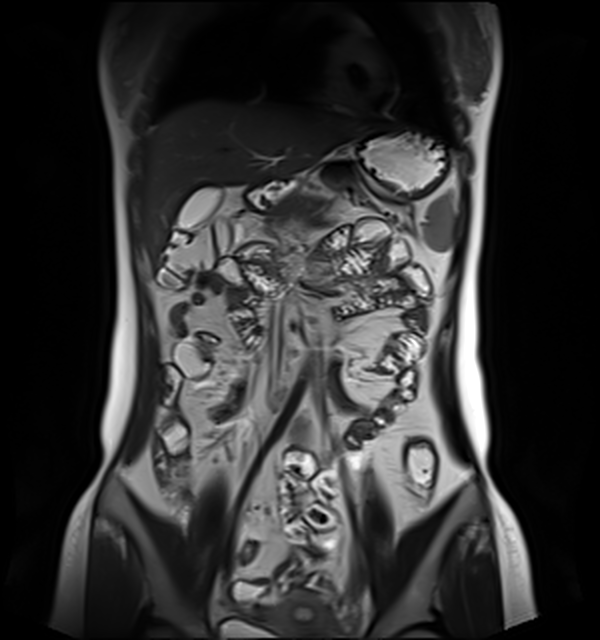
Bowel MRI (enterography), T2-weighted, coronal plane.
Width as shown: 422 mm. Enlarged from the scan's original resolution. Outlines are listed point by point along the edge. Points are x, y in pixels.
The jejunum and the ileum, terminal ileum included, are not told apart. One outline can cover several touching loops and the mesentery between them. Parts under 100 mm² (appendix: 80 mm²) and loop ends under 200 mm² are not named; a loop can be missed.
This slice shows the stomach on both sides of the midline, the duodenum, the small intestine (jejunum and ileum) on both sides of the midline, the cecum to the right of the midline, the ascending colon to the right of the midline, the transverse colon on both sides of the midline, the descending colon to the left of the midline and the sigmoid colon.
The stomach lies in 2 separate regions: outline 286,176 297,176 301,180 301,187 295,193 290,193 263,215 246,207 242,199 246,188 265,182 268,178; outline 402,130 423,130 433,134 449,152 447,177 431,193 419,199 406,199 390,193 356,161 356,148 362,140.
The duodenum lies at outline 338,222 351,226 347,243 335,255 328,257 327,261 320,263 314,259 312,248 320,236.
Small intestine (jejunum and ileum), 6 separate parts: outline 252,240 273,244 271,265 279,268 293,285 279,299 264,299 257,310 259,323 265,328 265,339 255,351 244,349 226,315 223,295 214,295 206,289 203,292 205,303 189,308 185,316 189,335 207,330 219,336 221,343 213,354 215,363 209,377 201,383 186,379 181,386 177,409 191,428 189,453 176,451 172,455 166,438 156,433 172,413 162,405 162,398 168,391 164,383 164,364 170,361 170,348 176,341 170,335 168,310 174,304 190,299 198,289 198,274 215,270 222,258 231,256 242,244; outline 236,382 243,384 241,409 229,421 216,425 208,417 208,408 221,404 232,384; outline 290,550 295,550 301,556 301,585 295,591 282,595 270,585 259,603 240,603 228,595 228,584 234,580 265,578 271,584 270,570; outline 250,534 261,542 263,555 251,563 238,563 236,556 244,540 250,539; outline 288,446 313,452 322,466 337,464 339,468 341,495 335,502 339,533 333,549 292,547 280,531 276,482 282,471 282,452; outline 364,216 383,218 409,244 413,259 427,270 433,282 433,301 429,306 425,353 415,364 419,372 417,397 402,405 397,410 395,421 365,444 367,459 363,465 359,469 350,469 342,459 342,436 358,416 340,413 336,409 330,395 330,384 337,380 354,402 375,410 386,394 396,387 396,378 370,371 370,368 378,359 386,338 392,332 404,329 399,307 382,307 339,323 332,317 334,306 351,300 356,292 372,281 369,277 338,275 332,267 334,256 348,243 352,231 350,224.
The cecum occupies outline 154,474 166,482 191,482 187,484 187,489 177,505 168,505 160,497 152,481.
The ascending colon is seen at outline 154,434 161,434 165,438 172,456 176,452 183,452 191,460 191,473 187,479 162,479 150,467 148,450 152,447 150,438.
Transverse colon, 2 separate parts: outline 214,220 241,222 247,234 241,245 232,249 227,257 222,257 215,269 198,273 195,281 183,291 160,287 154,281 154,274 162,263 162,250 168,243 170,232 174,228 195,230; outline 328,158 353,158 359,164 365,183 378,194 411,204 411,227 398,229 375,209 352,203 345,193 340,193 339,197 304,195 300,190 304,189 308,174.
Descending colon: outline 418,432 425,432 431,438 439,454 439,469 427,487 416,487 408,481 400,463 400,442.
The sigmoid colon lies in 2 separate regions: outline 316,570 327,572 333,580 339,592 337,605 326,605 319,589 304,589 304,576; outline 308,550 313,550 314,552 329,552 331,559 329,560 329,563 326,563 325,565 312,563 311,561 308,561 308,558 304,555 304,552 307,552.